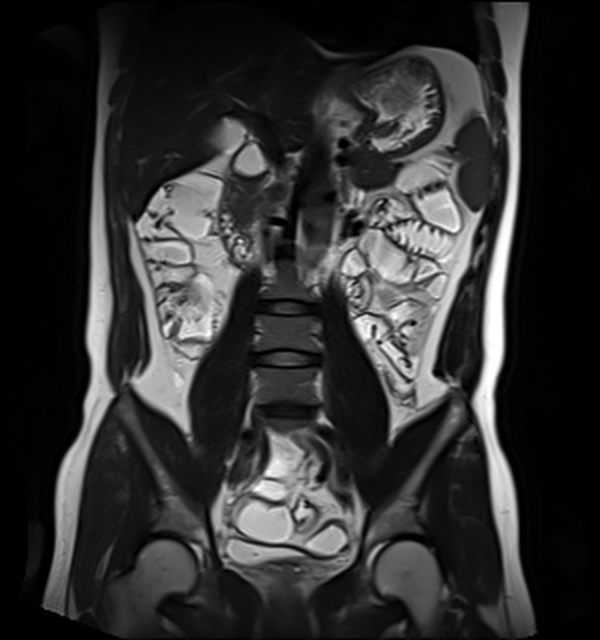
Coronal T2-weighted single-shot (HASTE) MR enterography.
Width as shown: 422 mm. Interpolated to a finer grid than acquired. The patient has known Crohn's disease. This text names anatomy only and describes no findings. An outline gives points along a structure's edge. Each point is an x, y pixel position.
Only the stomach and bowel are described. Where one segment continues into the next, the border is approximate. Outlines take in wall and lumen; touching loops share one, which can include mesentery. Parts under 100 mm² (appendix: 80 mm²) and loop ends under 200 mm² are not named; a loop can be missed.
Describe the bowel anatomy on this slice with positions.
The slice passes through the stomach to the left of the midline, the duodenum, the small intestine to the left of the midline, the cecum to the right of the midline, the ascending colon to the right of the midline, the descending colon to the left of the midline and the sigmoid colon on both sides of the midline.
Stomach: outline 408,54 423,56 435,66 445,96 445,121 439,133 417,151 401,157 378,157 356,139 356,132 364,123 366,114 347,99 342,99 340,88 362,72.
The duodenum is seen at outline 246,140 259,142 267,156 269,171 263,177 246,177 229,206 235,225 249,234 255,244 255,257 240,269 228,261 222,240 216,235 216,218 226,199 224,190 232,179 228,162.
The small intestine is seen at outline 374,196 401,198 420,220 453,238 453,257 443,266 449,276 447,291 437,304 427,339 421,346 419,373 411,381 404,379 386,359 375,339 360,343 348,331 350,316 340,281 340,260 368,229 364,206, not counting the area inside outline 368,268 375,268 375,271 384,280 387,280 390,284 397,286 402,292 405,292 400,293 393,289 380,289 377,292 377,295 379,296 379,301 385,306 385,309 381,313 370,309 370,304 372,303 372,286 370,285 370,274 368,273.
The cecum is seen at outline 168,346 177,348 179,355 189,362 189,369 183,376 183,389 176,389 170,381 172,372 178,366 166,355.
Ascending colon: outline 190,168 199,168 225,182 217,217 209,224 207,235 191,242 193,263 200,274 211,278 219,314 209,345 193,361 188,361 177,347 160,335 154,294 134,233 134,222 150,194 168,178.
The descending colon lies in 2 separate regions: outline 370,340 375,340 375,343 379,346 379,349 383,352 385,359 397,370 397,373 404,380 407,380 408,382 415,380 415,387 417,388 417,395 419,396 419,407 417,409 414,409 413,411 404,411 390,397 390,390 388,389 386,382 384,381 384,372 386,371 386,360 384,359 384,356 375,347 370,347 369,345 366,345; outline 414,158 431,158 447,174 463,216 463,227 457,235 448,235 420,219 408,198 394,187 396,170.
The sigmoid colon lies in 2 separate regions: outline 272,458 285,468 291,486 283,507 293,506 300,494 307,494 305,499 321,508 321,517 311,529 301,533 294,531 283,543 262,543 242,537 230,525 232,504 256,481; outline 332,518 345,524 349,534 349,547 333,559 316,559 306,553 304,542 326,520.